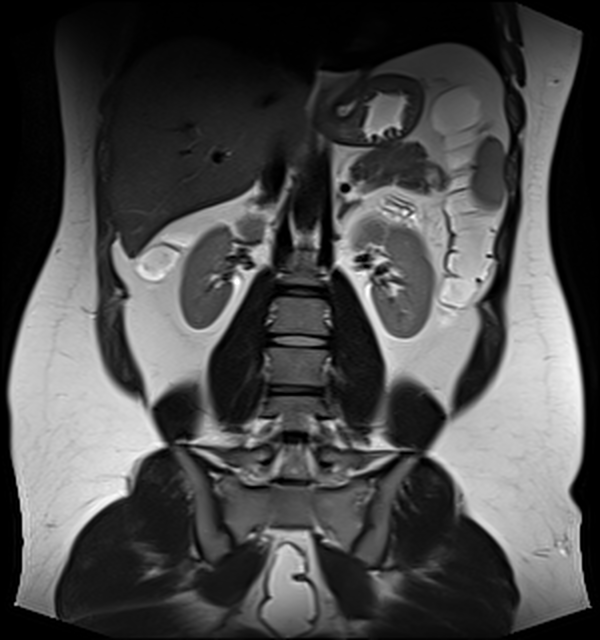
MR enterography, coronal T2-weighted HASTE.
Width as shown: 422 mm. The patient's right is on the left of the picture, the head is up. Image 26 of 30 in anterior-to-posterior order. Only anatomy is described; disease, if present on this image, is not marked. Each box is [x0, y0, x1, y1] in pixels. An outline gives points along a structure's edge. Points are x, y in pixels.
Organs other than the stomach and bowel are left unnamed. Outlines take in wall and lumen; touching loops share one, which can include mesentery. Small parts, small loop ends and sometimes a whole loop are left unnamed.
Seen on this image: the stomach to the left of the midline, the small intestine to the left of the midline, the ascending colon to the right of the midline, the descending colon to the left of the midline and the rectum.
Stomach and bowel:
- Stomach: box [344, 74, 425, 147]
- Small intestine: box [384, 198, 417, 221]
- Ascending colon: box [134, 234, 189, 283]
- Descending colon: outline 440,92 481,104 481,119 477,124 471,160 471,189 479,207 495,222 495,261 491,273 469,305 445,327 438,323 438,290 444,277 444,254 448,243 442,200 450,189 452,172 446,165 444,144 430,127 428,117 430,106
- Rectum: box [256, 542, 319, 639]